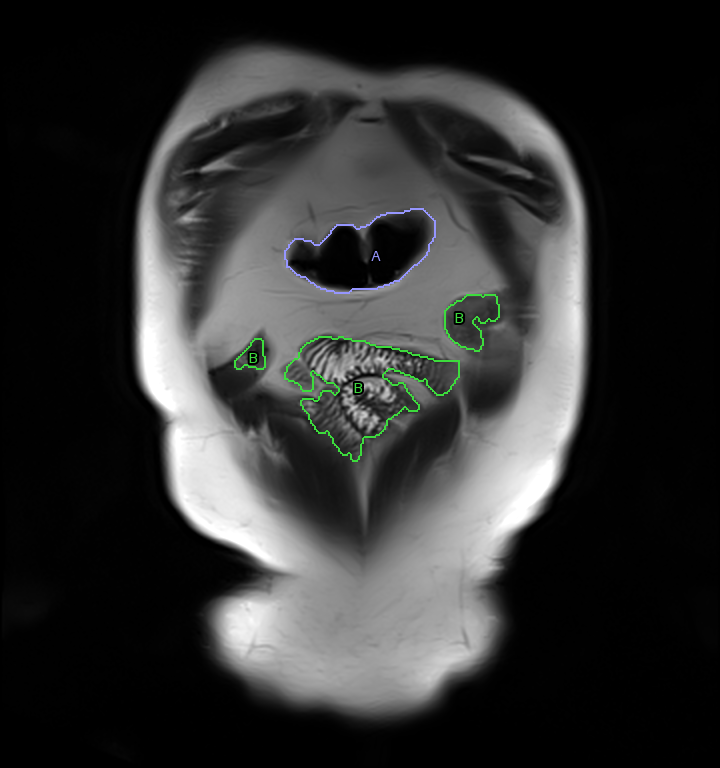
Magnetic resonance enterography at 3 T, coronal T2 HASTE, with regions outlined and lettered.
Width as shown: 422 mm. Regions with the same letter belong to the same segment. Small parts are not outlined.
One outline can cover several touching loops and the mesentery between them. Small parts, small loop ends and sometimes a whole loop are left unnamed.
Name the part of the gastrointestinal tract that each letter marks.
A: transverse colon
B: small bowel